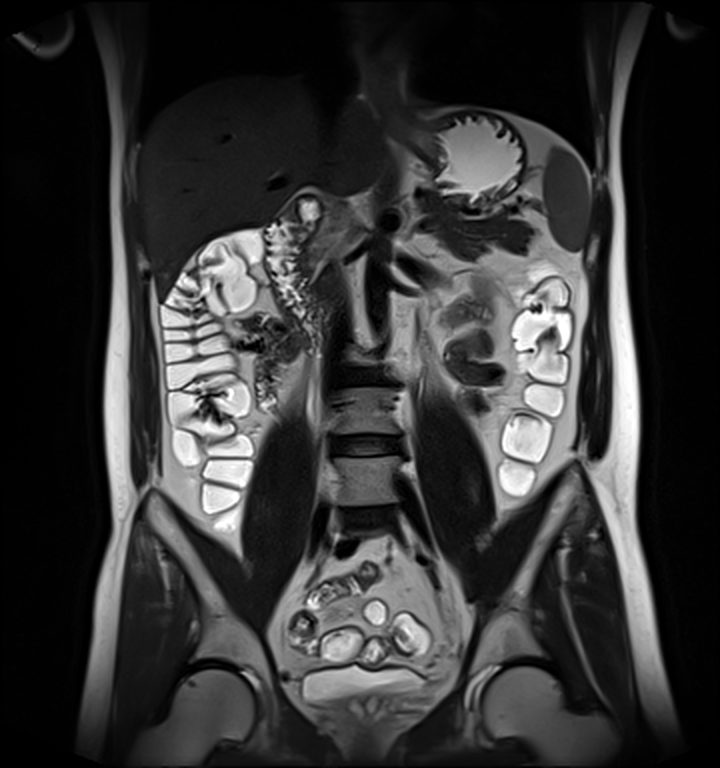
Coronal T2-weighted single-shot (HASTE) MR enterography.
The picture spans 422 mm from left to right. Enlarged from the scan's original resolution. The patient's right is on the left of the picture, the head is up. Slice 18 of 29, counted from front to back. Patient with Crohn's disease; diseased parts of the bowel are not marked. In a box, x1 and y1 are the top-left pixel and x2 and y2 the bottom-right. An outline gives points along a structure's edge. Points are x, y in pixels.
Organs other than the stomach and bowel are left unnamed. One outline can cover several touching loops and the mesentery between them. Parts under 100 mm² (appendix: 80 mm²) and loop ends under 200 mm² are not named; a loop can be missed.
The slice passes through the stomach on the patient's left, the duodenum on the patient's right, the small intestine on both sides of the midline, the ascending colon on the patient's right, the descending colon on the patient's left and the sigmoid colon.
The stomach is seen at box x1=424 y1=110 x2=527 y2=205.
The duodenum occupies outline 302,192 311,192 323,202 319,229 305,250 313,268 309,289 329,310 319,347 314,347 300,324 274,303 260,263 260,228 281,216.
Small intestine, 5 separate parts: outline 254,312 267,312 293,322 305,338 305,349 281,368 277,405 267,413 254,407 250,389 254,356 234,349 230,337 238,333 236,320; outline 362,562 377,564 381,577 359,595 348,595 324,605 317,614 317,625 323,632 353,624 368,636 385,638 389,644 385,661 373,669 359,665 332,667 317,657 308,657 292,649 286,639 286,628 292,614 302,609 304,596 322,580 349,574; box x1=362 y1=598 x2=389 y2=625; box x1=440 y1=298 x2=487 y2=329; box x1=442 y1=330 x2=505 y2=415.
The ascending colon occupies box x1=158 y1=228 x2=261 y2=515.
Descending colon: outline 536,260 551,262 571,290 569,307 575,316 575,333 567,350 571,371 565,384 565,409 553,424 553,439 545,459 535,466 535,481 525,495 510,497 498,483 496,472 504,459 498,438 502,424 524,409 522,388 528,383 516,363 510,326 522,309 518,290 526,283 526,270.
Sigmoid colon: box x1=388 y1=610 x2=433 y2=657.